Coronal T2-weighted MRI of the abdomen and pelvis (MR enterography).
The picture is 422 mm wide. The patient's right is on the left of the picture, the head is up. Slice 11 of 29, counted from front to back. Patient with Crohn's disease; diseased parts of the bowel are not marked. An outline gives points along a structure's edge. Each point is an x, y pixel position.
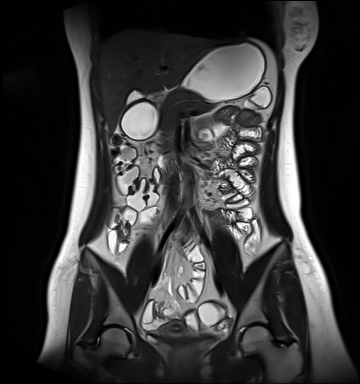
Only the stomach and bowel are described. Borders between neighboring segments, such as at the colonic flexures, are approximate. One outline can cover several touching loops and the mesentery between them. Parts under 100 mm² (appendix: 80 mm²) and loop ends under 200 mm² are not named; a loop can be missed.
The slice passes through the stomach on both sides of the midline, the duodenum, the jejunum/ileum on both sides of the midline, the cecum on the patient's right, the ascending colon on the patient's right, the transverse colon on both sides of the midline, the descending colon on the patient's left and the sigmoid colon.
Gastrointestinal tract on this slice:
- Stomach: outline 141,99 149,100 156,105 160,114 159,125 155,134 151,137 145,140 134,140 121,131 119,121 127,106; outline 242,41 251,41 257,44 262,49 266,59 264,76 252,92 231,101 210,103 196,93 180,86 186,73 208,51 221,45 234,44
- Duodenum: outline 167,157 173,158 177,161 180,167 177,172 169,174 166,171 163,171; outline 207,115 212,118 212,123 202,127 198,131 195,130 195,125 193,122 194,119
- Jejunum/ileum: outline 154,205 156,205 158,208 158,212 152,222 148,224 140,222 138,214 146,208; outline 150,299 158,303 166,302 172,304 176,302 178,304 177,311 180,316 190,309 194,309 199,323 198,329 193,330 189,328 180,318 171,319 155,330 144,329 140,323 140,317 146,303; outline 189,239 199,245 205,262 203,290 194,303 183,299 176,290 179,285 186,284 192,277 192,263 187,260 182,251 184,243; outline 227,105 253,110 260,114 262,118 260,125 263,129 263,136 260,142 260,150 256,155 258,162 254,168 256,181 253,186 255,193 250,202 255,216 250,221 250,232 241,239 235,238 224,223 214,221 209,214 211,211 225,206 217,189 220,180 209,176 207,164 219,155 226,157 230,153 229,151 223,150 221,147 218,148 214,143 229,130 230,124 223,120 213,119 212,117 218,109
- Cecum: outline 107,227 111,230 119,227 120,233 128,239 129,244 122,253 115,255 109,251 106,241
- Ascending colon: outline 114,206 127,206 137,213 136,220 131,226 131,232 127,236 121,233 119,226 111,229 107,225 111,209
- Transverse colon: outline 114,133 120,135 136,148 137,158 135,163 139,167 141,178 149,179 152,176 153,168 156,165 157,157 159,155 165,157 160,181 156,189 159,195 158,200 153,205 147,206 137,212 126,205 125,197 121,195 116,188 115,174 112,169 114,164 109,144 109,137; outline 215,121 223,121 229,124 228,130 221,138 210,142 198,137 197,134 202,128 209,127; outline 262,85 267,86 271,91 272,99 270,104 263,109 242,107 243,101
- Descending colon: outline 255,217 259,219 261,226 261,242 244,242 245,238 252,230 251,221
- Sigmoid colon: outline 211,299 224,304 227,307 227,315 215,325 206,327 199,321 196,310 202,302; outline 244,243 260,243 260,244 253,255 249,255 244,250